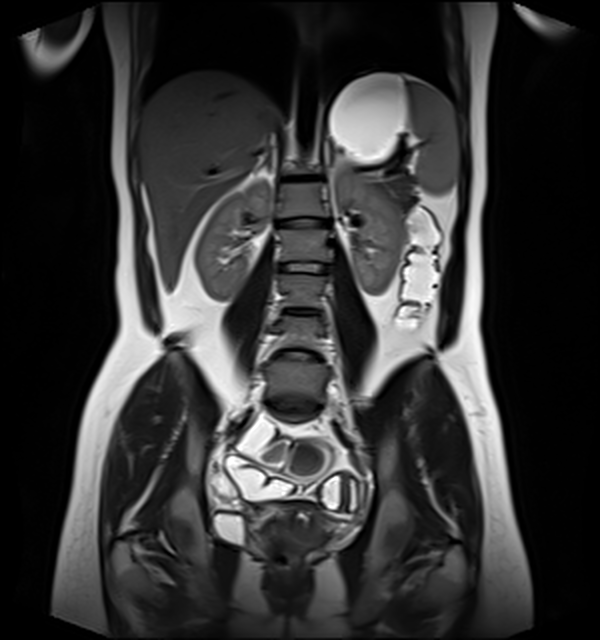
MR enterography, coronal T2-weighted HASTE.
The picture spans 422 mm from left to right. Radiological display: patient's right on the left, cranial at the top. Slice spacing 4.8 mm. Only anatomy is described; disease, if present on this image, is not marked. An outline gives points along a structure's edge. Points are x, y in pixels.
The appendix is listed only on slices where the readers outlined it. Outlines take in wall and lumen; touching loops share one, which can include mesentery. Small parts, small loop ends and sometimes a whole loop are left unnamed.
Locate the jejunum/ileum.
Outline (230, 452) (233, 453) (225, 458) (225, 475) (235, 486) (239, 496) (233, 503) (220, 499) (210, 485) (212, 474) (224, 467) (224, 458).
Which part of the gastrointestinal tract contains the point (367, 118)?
Stomach.
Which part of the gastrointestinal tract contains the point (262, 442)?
Sigmoid colon.
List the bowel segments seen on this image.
Seen on this image: the stomach to the left of the midline, the jejunum/ileum to the right of the midline, the descending colon to the left of the midline and the sigmoid colon on both sides of the midline.